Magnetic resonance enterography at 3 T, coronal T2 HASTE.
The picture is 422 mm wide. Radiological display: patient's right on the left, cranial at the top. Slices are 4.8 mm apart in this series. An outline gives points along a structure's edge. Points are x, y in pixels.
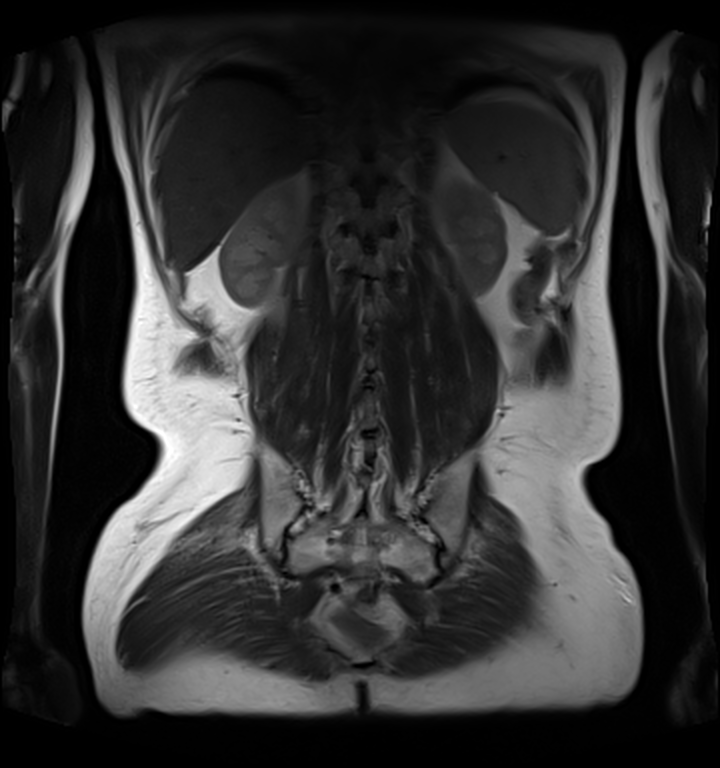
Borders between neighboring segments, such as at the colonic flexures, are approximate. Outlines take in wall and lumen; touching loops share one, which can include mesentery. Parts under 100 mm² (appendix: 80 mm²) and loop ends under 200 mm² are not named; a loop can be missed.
This slice shows the descending colon on the left side and the rectum.
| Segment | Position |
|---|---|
| descending colon | outline 534,246 541,246 547,252 551,260 551,277 537,302 537,313 531,319 520,319 512,311 512,290 516,280 530,267 528,252 |
| rectum | outline 344,610 385,630 385,641 373,647 362,647 346,637 332,621 |